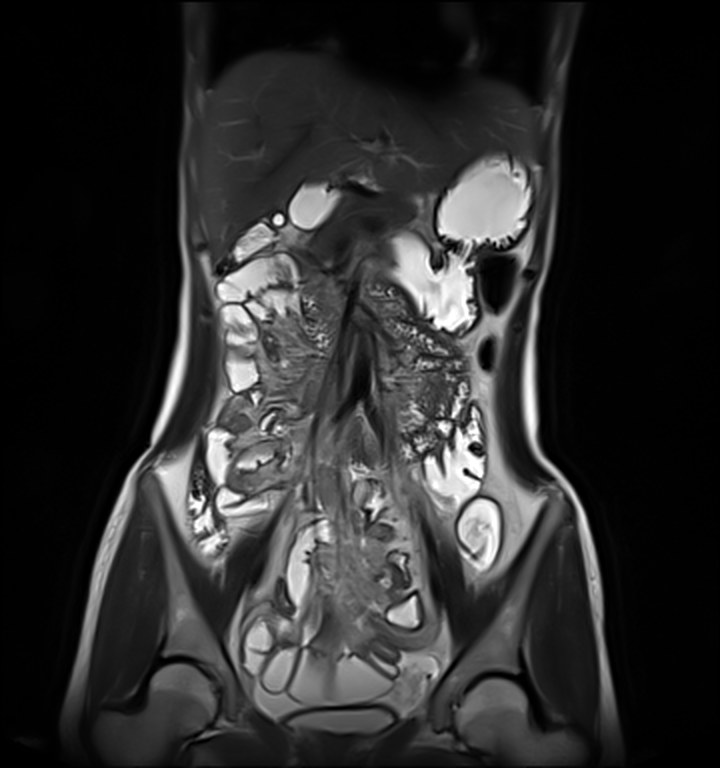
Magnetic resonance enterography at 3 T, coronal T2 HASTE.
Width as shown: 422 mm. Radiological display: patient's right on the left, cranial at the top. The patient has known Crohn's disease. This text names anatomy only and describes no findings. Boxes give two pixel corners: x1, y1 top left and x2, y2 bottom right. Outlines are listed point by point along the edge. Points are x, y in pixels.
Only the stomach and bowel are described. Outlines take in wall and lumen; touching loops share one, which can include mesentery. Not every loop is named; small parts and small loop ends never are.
This slice shows the stomach to the left of the midline, the duodenum, the small intestine on both sides of the midline, the cecum to the right of the midline, the ascending colon to the right of the midline, the transverse colon to the left of the midline, the descending colon to the left of the midline and the sigmoid colon.
Gastrointestinal tract on this slice:
- Stomach: outline 490,148 505,148 527,162 535,180 535,205 529,229 515,247 486,247 475,256 473,265 483,319 467,337 452,339 432,331 406,296 384,277 386,238 396,230 411,228 421,232 439,254 442,244 432,231 436,196 460,164
- Duodenum: box x1=286 y1=180 x2=339 y2=229
- Small intestine: outline 268,254 289,254 295,260 301,285 317,296 323,308 331,345 327,353 316,353 300,335 293,317 273,324 287,365 276,367 261,351 257,352 257,363 267,399 297,406 297,417 289,424 287,434 291,463 282,471 278,462 272,461 247,476 256,488 279,490 281,499 273,511 226,523 226,516 218,511 212,472 206,467 212,434 202,429 202,420 210,411 210,396 218,388 228,387 228,346 220,319 222,302 214,282 222,274 237,272, excluding the area inside outline 256,408 261,408 261,411 255,420 254,427 254,422 250,417 250,410 255,410 and outline 252,428 257,439 249,445 238,445 238,438; outline 316,504 323,506 323,513 333,522 337,543 322,545 311,558 313,579 305,602 305,621 315,628 311,647 335,660 346,648 352,652 367,650 372,642 383,638 417,656 415,665 387,695 335,709 304,707 285,693 266,693 242,667 242,636 258,616 276,642 285,642 298,629 280,611 276,590 294,534 314,519; outline 352,460 361,460 371,466 375,476 369,480 371,495 361,504 363,519 372,524 385,522 395,530 383,541 372,537 365,544 367,549 360,545 360,534 364,531 360,527 362,520 358,506 350,497 350,476 346,468; outline 376,284 397,290 432,332 451,338 465,352 471,366 471,397 453,418 451,439 441,444 441,455 430,451 423,458 427,489 412,477 410,466 398,453 396,414 408,397 410,384 398,375 388,355 384,312 370,295 370,288; outline 386,564 391,564 393,568 395,585 405,591 394,595 378,585 376,576
- Cecum: outline 254,604 277,606 297,629 285,641 276,641 264,627 262,616 258,615 242,635 244,616
- Ascending colon: outline 202,430 211,434 205,467 211,472 217,511 225,516 229,538 213,561 204,561 200,557 200,546 188,529 188,518 182,505 182,500 188,495 198,434; outline 262,220 267,220 275,228 277,245 267,255 246,263 237,271 216,275 212,266 222,256 228,255 232,240
- Transverse colon: outline 470,400 475,400 487,416 485,475 481,487 461,509 436,507 426,487 424,458 437,452 444,459 442,444 452,439 454,420; box x1=478 y1=334 x2=497 y2=371
- Descending colon: outline 476,492 493,494 493,497 499,504 497,515 490,517 479,511 474,513 468,509 466,502; box x1=476 y1=254 x2=519 y2=313
- Sigmoid colon: outline 372,478 377,478 393,498 393,505 373,523 364,519 362,507 372,495; box x1=382 y1=590 x2=427 y2=631; outline 390,548 411,556 411,575 415,582 411,589 400,589 396,585 394,568 386,555; box x1=454 y1=502 x2=505 y2=575